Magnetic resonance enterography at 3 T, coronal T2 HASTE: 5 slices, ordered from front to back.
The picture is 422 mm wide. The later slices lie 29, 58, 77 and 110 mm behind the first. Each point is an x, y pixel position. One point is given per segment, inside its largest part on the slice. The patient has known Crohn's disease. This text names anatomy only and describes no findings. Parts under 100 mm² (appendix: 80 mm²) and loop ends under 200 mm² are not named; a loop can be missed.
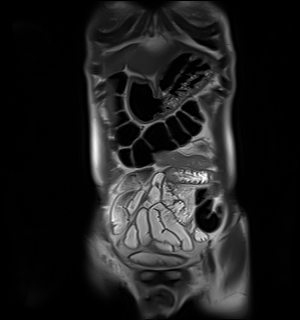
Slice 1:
Stomach (187, 74), small intestine (jejunum and ileum) (204, 177), transverse colon (136, 148), sigmoid colon (208, 217).
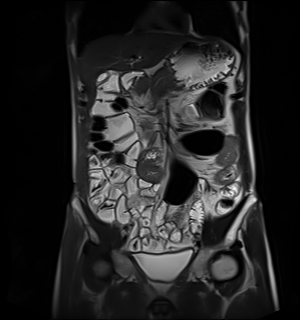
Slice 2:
Stomach (200, 62), small intestine (jejunum and ileum) (199, 215), ascending colon (98, 140), transverse colon (120, 130), sigmoid colon (182, 181).
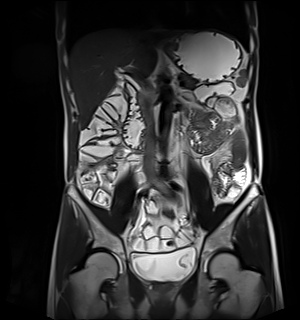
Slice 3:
Stomach (210, 57), duodenum (132, 134), small intestine (jejunum and ileum) (238, 177), cecum (87, 166), ascending colon (98, 140), descending colon (217, 97), sigmoid colon (233, 191).
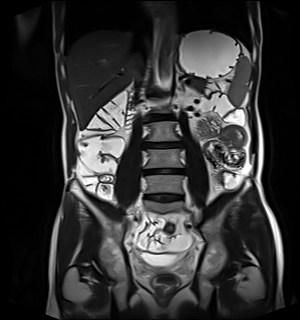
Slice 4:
Stomach (209, 54), duodenum (131, 110), small intestine (jejunum and ileum) (211, 147), cecum (108, 164), ascending colon (98, 138), descending colon (213, 100), sigmoid colon (230, 184), rectum (165, 284).
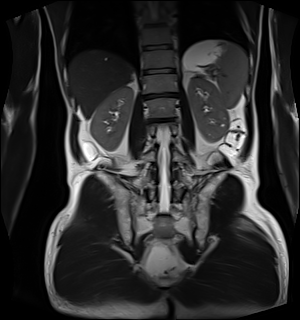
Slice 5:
Stomach (197, 57), cecum (109, 160), ascending colon (89, 150), descending colon (234, 140), rectum (161, 260).
In order along the tract: stomach on slices 1, 2, 3, 4 and 5; duodenum on slices 3 and 4; small intestine (jejunum and ileum) on slices 1, 2, 3 and 4; cecum on slices 3, 4 and 5; ascending colon on slices 2, 3, 4 and 5; transverse colon on slices 1 and 2; descending colon on slices 3, 4 and 5; sigmoid colon on slices 1, 2, 3 and 4; rectum on slices 4 and 5.